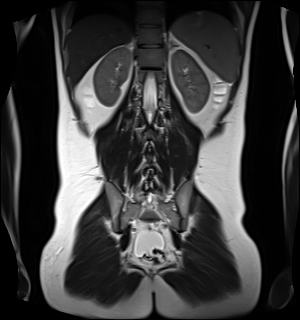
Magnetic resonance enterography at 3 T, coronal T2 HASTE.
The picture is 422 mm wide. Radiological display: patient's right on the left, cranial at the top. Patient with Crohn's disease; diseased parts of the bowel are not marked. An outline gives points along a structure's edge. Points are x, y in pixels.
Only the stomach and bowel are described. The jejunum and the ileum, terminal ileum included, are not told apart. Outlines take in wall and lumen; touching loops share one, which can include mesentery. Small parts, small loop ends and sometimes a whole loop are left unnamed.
This slice shows the ascending colon to the right of the midline, the descending colon to the left of the midline and the rectum.
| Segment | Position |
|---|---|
| ascending colon | outline 89,93 91,93 94,97 95,102 93,106 88,106 84,99 85,96 |
| descending colon | outline 215,76 221,78 228,84 225,99 218,108 213,108 211,104 213,94 212,81 |
| rectum | outline 145,228 159,231 164,237 165,246 163,251 166,259 160,264 153,264 147,258 139,258 133,253 134,238 140,230 |